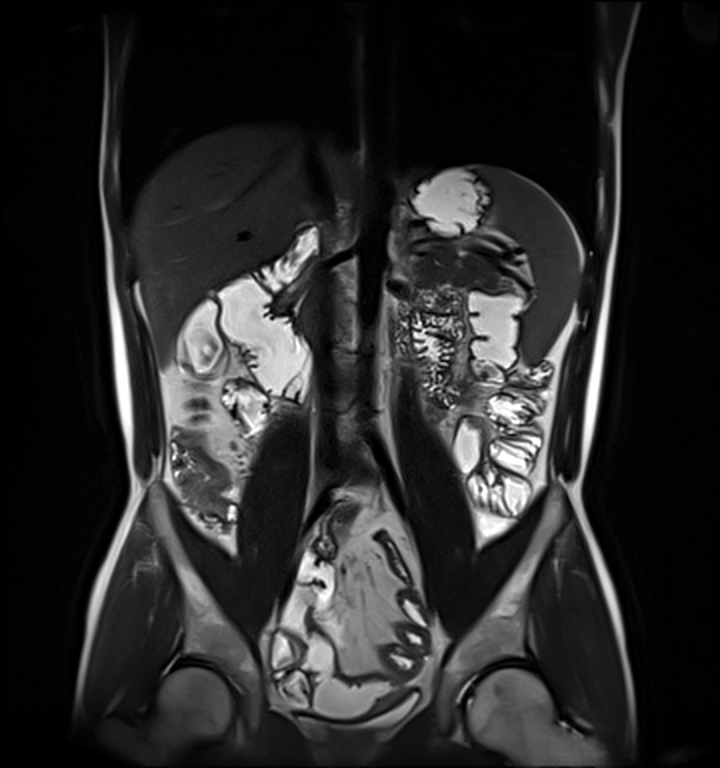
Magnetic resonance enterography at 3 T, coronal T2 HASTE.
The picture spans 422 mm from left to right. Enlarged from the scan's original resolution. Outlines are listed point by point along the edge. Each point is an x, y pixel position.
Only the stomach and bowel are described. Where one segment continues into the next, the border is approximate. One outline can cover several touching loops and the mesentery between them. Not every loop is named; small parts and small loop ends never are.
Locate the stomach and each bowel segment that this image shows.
Seen on this image: the stomach on the patient's left, the duodenum on the patient's right, the small intestine on both sides of the midline, the cecum on the patient's right, the ascending colon on the patient's right, the transverse colon on the patient's right, the descending colon on the patient's left and the sigmoid colon.
Stomach: outline (450, 164) (473, 168) (489, 184) (493, 203) (477, 231) (444, 241) (426, 231) (410, 209) (408, 198) (418, 180).
The duodenum lies at outline (306, 224) (321, 228) (321, 249) (271, 306) (274, 314) (293, 314) (299, 333) (313, 350) (311, 393) (305, 405) (298, 405) (272, 397) (254, 383) (240, 352) (226, 341) (218, 325) (214, 294) (234, 276) (281, 254) (296, 230).
The small intestine appears in 6 parts: outline (210, 458) (223, 464) (229, 472) (231, 485) (221, 495) (208, 483) (210, 478) (206, 466) (210, 465); outline (238, 376) (251, 378) (268, 396) (285, 400) (285, 407) (267, 422) (265, 429) (249, 439) (242, 437) (240, 428) (220, 403) (222, 386); outline (360, 504) (365, 508) (361, 515) (351, 521) (333, 522) (331, 535) (337, 555) (331, 561) (337, 572) (337, 585) (331, 605) (319, 616) (319, 623) (331, 636) (339, 669) (346, 676) (381, 674) (395, 678) (395, 672) (401, 683) (369, 717) (328, 721) (294, 709) (278, 693) (268, 667) (268, 640) (276, 627) (278, 610) (294, 583) (302, 552) (318, 532) (328, 529) (328, 518) (334, 510); outline (376, 528) (387, 530) (389, 539) (397, 548) (397, 553) (409, 572) (411, 585) (390, 573) (388, 552) (372, 537); outline (444, 280) (465, 292) (465, 337) (457, 348) (455, 373) (465, 374) (475, 382) (475, 395) (469, 403) (438, 415) (420, 387) (418, 364) (396, 347) (396, 330) (402, 312) (414, 303) (418, 288); outline (540, 360) (551, 362) (553, 375) (545, 392) (545, 409) (537, 418) (543, 443) (527, 478) (531, 486) (529, 499) (519, 515) (490, 513) (476, 507) (466, 485) (466, 478) (482, 465) (484, 446) (492, 435) (484, 402) (506, 383) (516, 366).
The cecum lies at outline (170, 456) (174, 460) (187, 460) (196, 470) (205, 468) (209, 478) (207, 485) (225, 500) (225, 513) (221, 519) (208, 523) (186, 503) (172, 479).
The ascending colon lies in 2 separate regions: outline (190, 396) (203, 396) (209, 402) (209, 417) (201, 425) (205, 449) (211, 461) (203, 469) (196, 469) (187, 459) (174, 459) (168, 453) (170, 428) (181, 426) (188, 419) (184, 402); outline (202, 296) (211, 296) (217, 302) (217, 329) (205, 341) (186, 347) (181, 365) (178, 365) (174, 361) (174, 352) (180, 322).
The transverse colon lies at outline (218, 326) (231, 352) (229, 371) (217, 379) (196, 379) (180, 367) (182, 356) (186, 348) (205, 342).
The descending colon lies in 2 separate regions: outline (464, 414) (483, 420) (487, 430) (483, 457) (477, 469) (469, 475) (458, 469) (452, 453) (454, 428); outline (472, 288) (509, 288) (527, 300) (517, 342) (519, 359) (501, 385) (478, 383) (468, 375) (466, 362) (472, 334) (466, 319) (466, 294).
The sigmoid colon is seen at outline (406, 584) (415, 590) (425, 608) (433, 640) (431, 653) (425, 656) (419, 675) (411, 681) (402, 681) (399, 673) (390, 671) (376, 657) (380, 646) (401, 646) (404, 643) (396, 637) (394, 628) (396, 624) (408, 621) (406, 612) (396, 603) (396, 592).